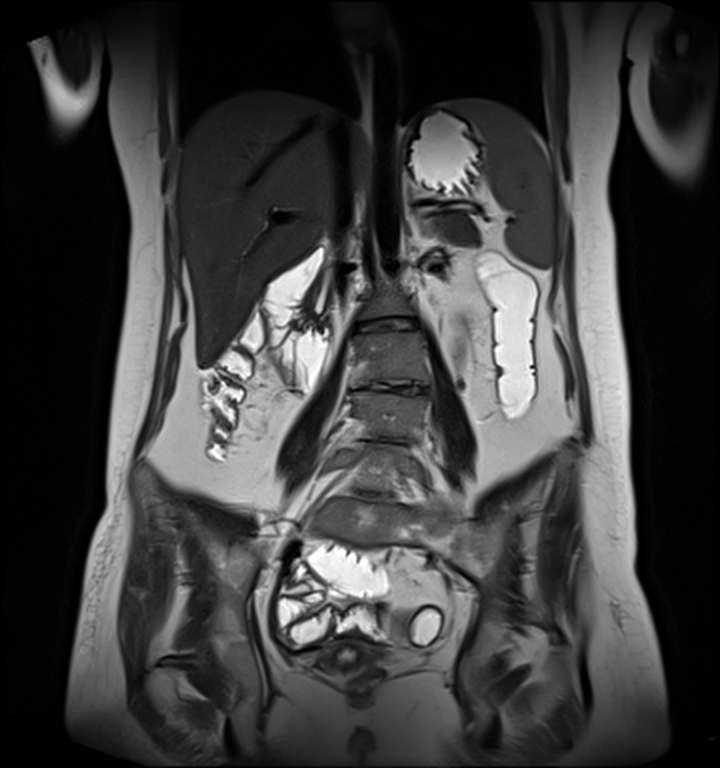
MR enterography, coronal T2-weighted HASTE.
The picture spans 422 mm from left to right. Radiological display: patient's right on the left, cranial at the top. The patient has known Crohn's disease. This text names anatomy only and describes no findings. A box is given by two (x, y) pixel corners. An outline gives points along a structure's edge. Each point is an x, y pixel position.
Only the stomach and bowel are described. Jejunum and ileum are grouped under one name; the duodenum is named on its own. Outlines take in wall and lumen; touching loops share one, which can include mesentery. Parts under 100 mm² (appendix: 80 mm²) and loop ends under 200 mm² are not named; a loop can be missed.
The slice passes through the stomach to the left of the midline, the duodenum, the jejunum/ileum, the ascending colon to the right of the midline, the descending colon to the left of the midline, the sigmoid colon to the left of the midline and the rectum.
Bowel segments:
- Stomach: box (404, 108)-(483, 199)
- Duodenum: box (258, 242)-(331, 391)
- Jejunum/ileum: box (274, 542)-(389, 647)
- Ascending colon: outline (254, 310) (265, 330) (265, 347) (257, 354) (255, 373) (245, 384) (247, 395) (239, 406) (239, 423) (231, 436) (227, 457) (216, 463) (204, 453) (210, 420) (200, 407) (200, 368) (216, 361)
- Descending colon: box (474, 250)-(539, 419)
- Sigmoid colon: box (406, 604)-(445, 647)
- Rectum: box (348, 666)-(385, 691)